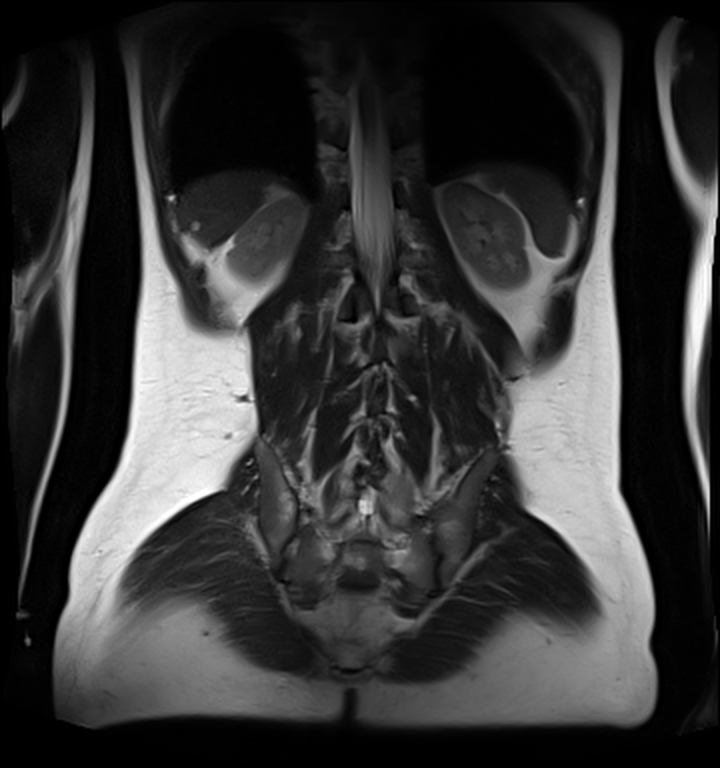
Magnetic resonance enterography at 3 T, coronal T2 HASTE.
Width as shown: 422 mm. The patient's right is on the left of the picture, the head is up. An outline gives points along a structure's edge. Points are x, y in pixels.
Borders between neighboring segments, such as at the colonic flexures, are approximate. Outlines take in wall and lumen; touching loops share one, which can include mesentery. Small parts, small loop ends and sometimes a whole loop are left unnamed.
This image shows no part of the stomach, small intestine, colon or rectum.